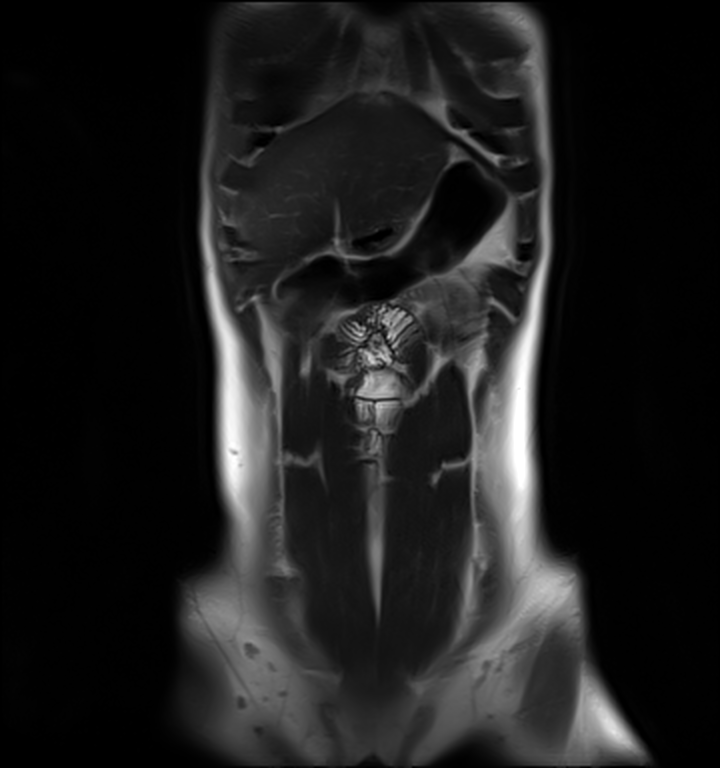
Coronal T2-weighted MRI of the abdomen and pelvis (MR enterography).
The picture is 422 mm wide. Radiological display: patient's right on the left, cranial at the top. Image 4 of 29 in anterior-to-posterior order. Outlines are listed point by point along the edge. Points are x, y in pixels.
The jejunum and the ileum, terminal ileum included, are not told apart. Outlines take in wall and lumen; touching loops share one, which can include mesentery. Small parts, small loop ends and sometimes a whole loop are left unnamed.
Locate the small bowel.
Outline 446,284 465,286 479,307 491,314 489,339 471,357 424,347 421,381 403,398 383,451 373,457 366,455 358,449 358,428 342,389 348,374 332,369 331,379 318,385 312,379 312,352 326,336 336,333 346,316 359,312 366,304 389,302 398,292 414,286, minus the area inside outline 422,306 425,306 425,307 419,312 419,317 416,317 416,314 412,310 415,310 416,308 421,308 and outline 458,320 459,320 459,327 457,328 457,331 454,333 453,331 450,331 450,330 458,323.
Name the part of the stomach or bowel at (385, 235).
Stomach.
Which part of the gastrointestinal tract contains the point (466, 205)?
Transverse colon.
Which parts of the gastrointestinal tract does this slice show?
This slice shows the stomach, the small bowel on both sides of the midline and the transverse colon on both sides of the midline.